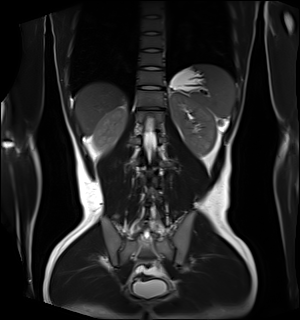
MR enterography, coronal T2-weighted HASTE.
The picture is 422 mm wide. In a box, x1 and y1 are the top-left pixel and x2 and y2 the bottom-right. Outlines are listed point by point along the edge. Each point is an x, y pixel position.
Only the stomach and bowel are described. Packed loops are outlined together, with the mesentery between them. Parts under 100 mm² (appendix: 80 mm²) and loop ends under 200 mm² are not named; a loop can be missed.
The slice passes through the stomach to the left of the midline, the descending colon to the left of the midline and the rectum.
The stomach occupies box x1=168 y1=67 x2=205 y2=92.
The descending colon occupies box x1=217 y1=117 x2=229 y2=137.
The rectum occupies box x1=131 y1=264 x2=168 y2=300.